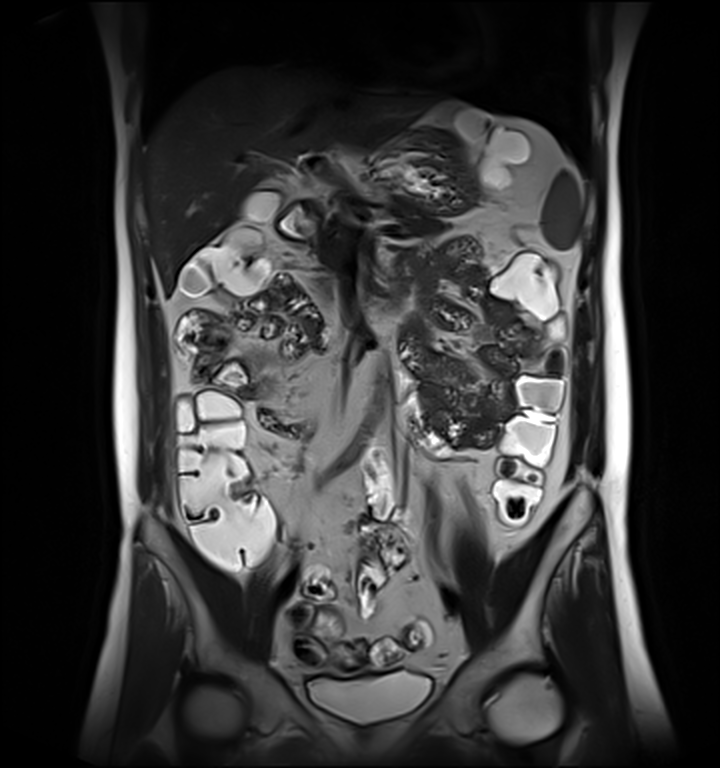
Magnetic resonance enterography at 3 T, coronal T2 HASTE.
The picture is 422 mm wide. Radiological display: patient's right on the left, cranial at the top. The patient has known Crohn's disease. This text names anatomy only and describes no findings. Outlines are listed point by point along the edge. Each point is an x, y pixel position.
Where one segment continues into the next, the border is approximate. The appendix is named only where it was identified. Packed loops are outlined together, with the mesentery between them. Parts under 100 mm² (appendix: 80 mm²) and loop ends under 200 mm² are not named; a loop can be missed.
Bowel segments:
- Stomach: outline 298,198 313,198 319,202 323,208 323,221 317,233 307,241 284,241 278,237 272,224 276,214; outline 426,126 453,130 467,144 469,163 477,166 479,179 487,188 485,199 471,211 438,215 399,187 370,181 368,172 374,160 407,146
- Duodenum: outline 422,240 453,240 455,251 424,269 413,280 409,297 397,309 378,311 376,280 398,250
- Small intestine (jejunum and ileum): outline 280,270 289,272 319,308 327,347 288,361 278,353 277,339 262,339 253,329 245,333 234,331 227,355 257,364 255,377 263,384 261,397 242,403 221,389 192,383 188,364 178,355 172,337 178,318 196,306 221,312 228,294 251,298 265,290; outline 260,406 271,408 282,422 301,422 307,428 307,435 301,439 288,439 266,431 256,421 256,408; outline 316,566 329,570 337,588 333,605 345,620 345,637 375,640 391,636 403,650 397,663 377,671 344,673 329,665 308,667 294,657 290,649 292,626 286,610 300,599 300,586; outline 372,446 387,458 395,476 395,489 405,504 409,561 392,573 379,590 373,617 360,619 354,572 360,557 358,518 366,507 362,456; outline 460,234 479,240 483,263 491,272 487,282 489,295 502,302 513,302 519,308 523,319 543,336 545,353 521,364 511,384 515,411 503,422 495,447 485,451 468,449 457,459 434,461 414,445 402,407 408,382 396,342 400,324 416,305 418,276 444,256 453,256 454,240 448,238, not counting the area inside outline 438,332 454,336 473,336 473,357 487,375 480,375 467,359 460,357 449,345 442,343 436,337
- Cecum: outline 254,490 273,502 281,520 279,537 261,563 241,571 224,571 194,547 186,526 201,524 221,512 228,500
- Ascending colon: outline 198,388 215,388 241,400 249,424 245,453 255,472 255,487 228,499 221,511 201,523 186,525 176,495 172,404 178,394 191,394; outline 184,262 205,268 211,276 213,289 207,297 192,299 182,293 178,268
- Transverse colon: outline 238,222 257,226 263,232 265,253 273,262 271,281 251,297 236,297 214,287 206,268 188,261 202,246 211,244; outline 492,126 509,126 525,132 533,148 529,161 511,170 511,181 503,189 488,189 482,183 478,169 484,153 484,140
- Descending colon: outline 522,248 555,260 561,268 559,295 567,318 567,335 561,344 565,399 557,416 553,457 545,468 543,499 525,527 510,529 498,523 490,495 490,486 496,479 494,464 500,457 498,442 504,422 518,411 514,380 522,364 530,358 541,358 548,344 513,301 490,295 488,282
- Sigmoid colon: outline 412,616 425,616 435,628 433,645 417,653 406,651 398,641 402,624